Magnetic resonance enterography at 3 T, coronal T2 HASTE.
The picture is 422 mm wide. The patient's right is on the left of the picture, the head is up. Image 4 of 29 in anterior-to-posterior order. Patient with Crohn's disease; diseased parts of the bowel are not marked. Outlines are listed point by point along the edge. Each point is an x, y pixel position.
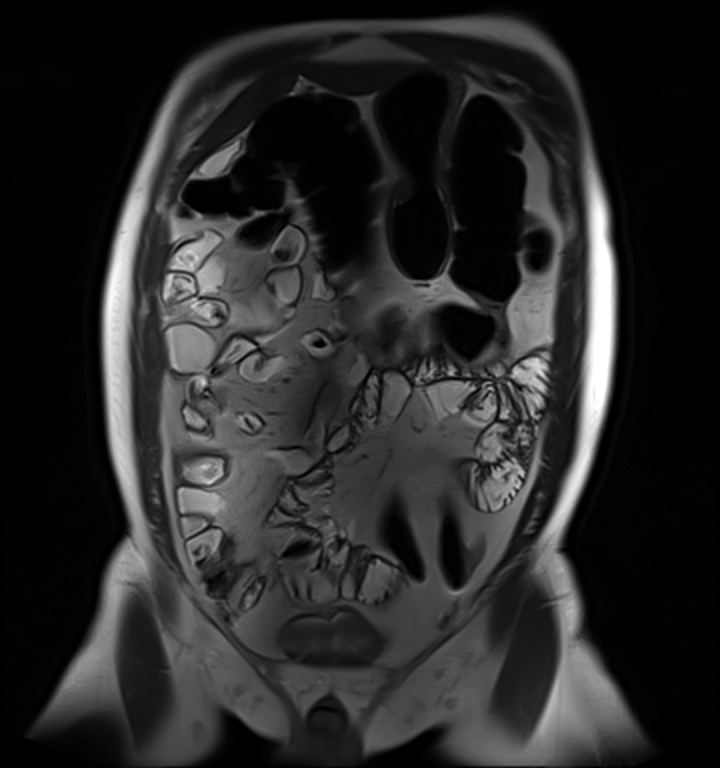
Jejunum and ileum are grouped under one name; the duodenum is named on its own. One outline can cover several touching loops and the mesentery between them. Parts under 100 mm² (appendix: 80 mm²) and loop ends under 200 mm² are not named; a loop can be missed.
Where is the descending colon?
Outline 532,222 547,226 555,238 549,267 543,273 530,273 522,267 520,236.
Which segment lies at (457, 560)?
Sigmoid colon.
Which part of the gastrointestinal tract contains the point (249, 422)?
Small bowel.
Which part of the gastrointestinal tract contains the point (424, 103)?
Stomach.
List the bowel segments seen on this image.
Seen on this image: the stomach, the small bowel on both sides of the midline, the transverse colon on both sides of the midline, the descending colon to the left of the midline and the sigmoid colon.